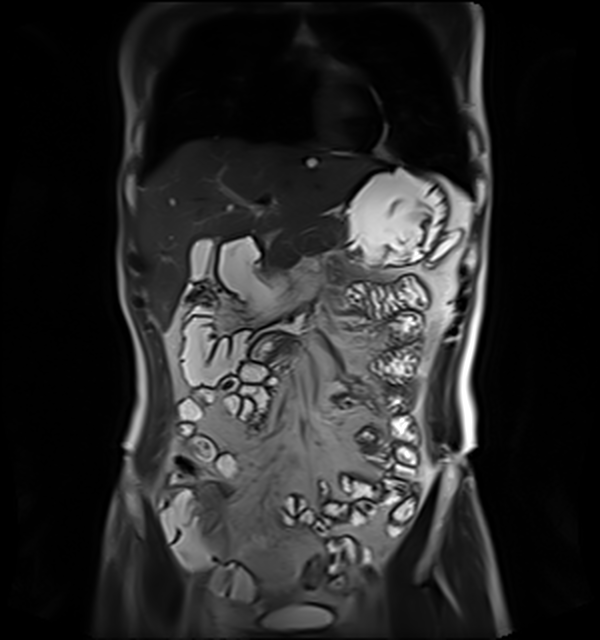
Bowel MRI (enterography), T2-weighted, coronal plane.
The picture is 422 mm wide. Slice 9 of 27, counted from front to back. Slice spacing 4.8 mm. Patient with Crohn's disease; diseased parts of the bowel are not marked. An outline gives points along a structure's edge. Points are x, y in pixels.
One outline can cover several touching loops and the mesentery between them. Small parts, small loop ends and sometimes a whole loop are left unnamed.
Seen on this image: the stomach on both sides, the duodenum on the left side, the small intestine (jejunum and ileum) on both sides, the cecum on the right side, the ascending colon on the right side, the transverse colon on both sides and the sigmoid colon on the left side.
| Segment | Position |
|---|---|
| stomach | outline 240,234 253,234 263,244 265,255 261,275 277,280 283,288 285,313 277,323 264,325 250,317 246,308 228,295 214,277 216,246 222,240; outline 394,166 405,166 441,184 449,198 445,235 431,255 419,263 401,267 362,267 344,253 344,208 368,174 |
| duodenum | outline 326,252 341,252 344,258 363,270 363,279 354,281 349,287 328,283 324,271 |
| small intestine (jejunum and ileum) | outline 278,330 283,330 286,336 299,336 301,345 295,354 295,363 285,373 279,372 279,383 271,398 265,429 255,435 248,433 246,424 230,415 222,400 216,399 205,408 203,417 197,422 197,431 211,436 220,450 231,452 239,471 235,477 224,479 212,469 211,473 204,473 198,479 200,472 196,460 176,433 178,400 196,388 217,388 246,361 250,344 258,336; outline 202,480 217,480 231,486 231,499 224,497 224,505 209,495 196,493 192,484 199,484; outline 314,554 321,554 327,566 321,585 313,593 304,593 289,605 272,609 267,615 256,615 253,603 236,603 225,597 216,597 206,589 206,580 222,560 237,560 247,566 264,592 271,594 278,588 293,588 306,562; outline 406,272 417,274 431,292 431,305 425,310 425,353 419,372 421,389 413,408 421,434 419,465 411,480 415,487 393,507 382,505 363,525 334,525 329,532 333,537 324,545 305,525 284,527 280,523 280,506 284,498 288,494 301,494 309,507 319,514 318,480 325,480 331,488 329,497 332,500 349,502 352,498 338,485 340,472 351,472 372,482 379,480 384,473 366,461 354,441 354,434 362,426 373,424 388,435 388,414 383,407 370,409 362,403 340,409 330,401 332,394 360,388 379,394 380,382 368,371 368,364 386,347 386,334 380,329 380,324 370,319 363,309 352,307 344,297 344,290 358,280 389,282 |
| cecum | outline 184,486 193,486 199,505 227,526 227,553 217,567 205,573 186,573 158,535 156,494 162,488 |
| ascending colon | outline 178,454 183,454 195,464 199,477 191,485 164,489 160,482 174,465 174,458 |
| transverse colon | outline 190,280 207,280 213,288 219,300 215,312 218,334 248,328 265,330 276,324 285,324 308,300 317,298 317,301 299,322 299,335 286,335 283,329 258,335 249,344 245,361 233,375 224,377 217,387 192,389 182,379 178,367 180,326 188,311 182,294; outline 458,228 465,228 465,235 451,255 437,267 424,269 424,260 432,255 448,232 |
| sigmoid colon | outline 334,536 353,536 362,546 371,548 373,552 373,559 369,563 352,563 345,568 345,595 328,593 324,587 324,574 328,569 324,546; outline 416,486 419,486 419,499 413,517 401,535 388,537 384,533 388,512 400,500 409,496 |